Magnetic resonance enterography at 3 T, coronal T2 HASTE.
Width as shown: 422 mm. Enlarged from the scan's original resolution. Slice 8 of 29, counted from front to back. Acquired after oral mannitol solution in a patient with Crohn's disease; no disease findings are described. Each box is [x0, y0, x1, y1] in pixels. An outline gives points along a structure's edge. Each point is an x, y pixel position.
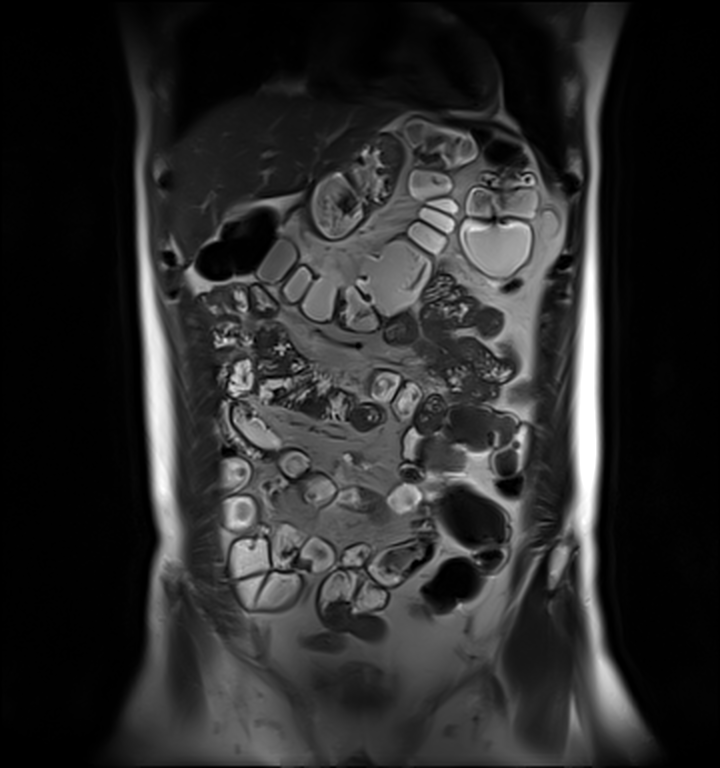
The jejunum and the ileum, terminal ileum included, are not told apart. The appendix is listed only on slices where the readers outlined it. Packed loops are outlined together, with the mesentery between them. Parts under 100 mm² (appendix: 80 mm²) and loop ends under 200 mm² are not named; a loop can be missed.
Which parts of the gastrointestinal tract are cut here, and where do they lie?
Seen on this image: the stomach, the small intestine (jejunum and ileum) on both sides, the cecum on the right side, the ascending colon on the right side, the transverse colon on both sides, the descending colon on the left side and the sigmoid colon on the left side.
The stomach is seen at outline 380,132 397,132 411,152 393,195 349,237 341,241 320,239 310,231 298,207 312,180.
Small intestine (jejunum and ileum): outline 436,268 449,272 480,302 503,312 505,325 501,333 486,339 485,345 495,348 498,342 513,344 521,360 513,381 527,382 533,397 527,405 512,405 506,397 510,386 506,385 493,402 497,409 449,410 443,425 428,435 421,446 425,499 435,510 433,519 439,534 433,557 391,590 385,609 379,612 387,628 379,643 368,645 344,635 341,647 335,651 312,649 306,638 324,629 314,607 321,575 305,574 307,591 289,609 260,613 240,607 224,571 232,532 247,532 258,523 260,500 254,495 256,486 273,476 276,466 271,461 254,461 249,455 240,455 231,445 220,445 216,406 222,388 216,376 222,356 210,345 210,318 200,296 214,286 234,282 261,286 279,306 275,319 287,328 293,345 336,386 360,400 369,400 364,386 376,368 389,368 412,380 422,377 422,366 414,352 409,347 388,345 380,330 394,318 420,307 422,292, excluding the area inside outline 458,330 469,330 471,333 468,333 467,335 458,335 456,333, outline 250,398 301,412 314,420 343,422 358,432 369,432 383,424 389,410 398,422 405,424 399,436 399,479 385,493 359,483 338,483 325,471 312,467 307,451 286,445 254,409 and outline 288,496 318,510 337,506 365,514 374,522 385,522 390,516 409,516 411,537 396,541 385,551 376,551 365,541 354,541 338,551 329,539 306,535 295,523 276,519.
The cecum occupies outline 244,492 259,500 259,519 247,531 228,531 220,519 220,504 222,500.
Ascending colon: outline 224,446 231,446 240,456 255,464 255,475 247,491 234,493 227,499 220,497 216,483.
The transverse colon occupies outline 412,112 426,118 453,116 468,122 489,122 498,132 517,138 525,146 541,192 541,207 531,220 531,257 515,275 496,277 488,283 466,263 458,251 456,236 452,235 445,251 435,258 419,307 386,319 373,333 354,333 335,323 306,319 293,305 282,303 249,275 220,283 204,279 196,271 194,262 200,248 215,240 226,222 265,206 275,212 279,233 289,236 299,248 300,262 340,284 351,284 362,260 388,238 403,232 420,207 406,191 412,152 396,131, excluding the area inside outline 478,158 485,162 481,181 467,190 460,207 450,195 454,189 450,174 473,164.
The descending colon lies in 2 separate regions: outline 526,424 531,428 531,447 525,460 527,479 521,497 510,501 494,487 496,476 490,469 488,456 494,446 525,430; box [490, 276, 523, 295].
The sigmoid colon occupies outline 454,408 513,412 525,422 525,429 491,449 465,454 463,481 495,500 509,514 511,555 501,571 485,578 473,601 438,615 420,611 424,603 420,588 446,558 465,556 468,550 448,535 434,506 426,499 422,446 428,436 444,425.